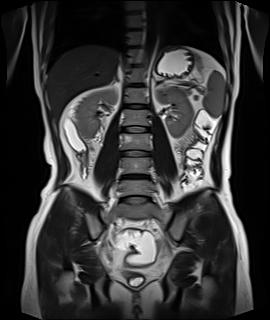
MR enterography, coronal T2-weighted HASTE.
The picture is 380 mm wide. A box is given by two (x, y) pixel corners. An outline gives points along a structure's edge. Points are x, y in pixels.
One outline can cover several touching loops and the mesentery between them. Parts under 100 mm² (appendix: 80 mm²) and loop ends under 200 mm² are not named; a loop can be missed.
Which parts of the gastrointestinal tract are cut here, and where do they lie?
This slice shows the stomach to the left of the midline, the duodenum to the right of the midline, the jejunum/ileum to the left of the midline, the cecum to the right of the midline, the ascending colon to the right of the midline, the descending colon to the left of the midline, the sigmoid colon and the rectum.
The stomach lies at box (155, 48)-(194, 78).
The duodenum lies in 2 separate regions: outline (76, 101) (79, 101) (79, 102) (75, 111) (75, 119) (72, 120) (68, 114) (68, 110) (69, 107); box (94, 126)-(104, 142).
Jejunum/ileum: outline (189, 131) (194, 134) (194, 139) (179, 154) (176, 151) (176, 146) (185, 137) (185, 135).
Cecum: box (81, 162)-(88, 179).
Ascending colon: outline (66, 117) (69, 117) (74, 122) (80, 137) (87, 145) (88, 159) (86, 161) (81, 160) (81, 154) (78, 153) (76, 150) (74, 151) (66, 140) (63, 129) (63, 120).
Descending colon: outline (202, 108) (206, 110) (212, 118) (217, 119) (217, 124) (202, 159) (202, 168) (204, 173) (203, 180) (199, 186) (192, 190) (184, 191) (179, 187) (179, 178) (183, 170) (180, 165) (180, 157) (190, 143) (195, 139) (192, 125) (198, 110).
The sigmoid colon occupies box (115, 227)-(155, 249).
Rectum, 2 separate parts: box (123, 244)-(158, 267); box (126, 272)-(145, 287).